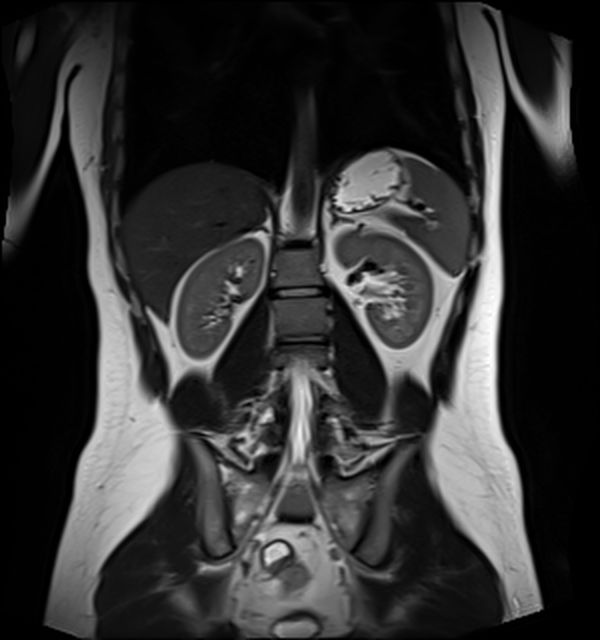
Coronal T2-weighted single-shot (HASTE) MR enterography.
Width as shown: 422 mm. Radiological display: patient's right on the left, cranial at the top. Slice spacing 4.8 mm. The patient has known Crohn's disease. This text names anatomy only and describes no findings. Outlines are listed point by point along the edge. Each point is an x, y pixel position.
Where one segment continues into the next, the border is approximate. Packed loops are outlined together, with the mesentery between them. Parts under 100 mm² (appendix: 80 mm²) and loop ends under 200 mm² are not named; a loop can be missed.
The slice passes through the stomach on the left side, the sigmoid colon and the rectum.
{"stomach": "outline (374, 148) (385, 148) (397, 156) (403, 166) (403, 185) (379, 207) (359, 213) (338, 213) (330, 203) (336, 170) (346, 160)", "sigmoid colon": "outline (276, 538) (287, 540) (293, 546) (295, 559) (276, 565) (271, 570) (275, 576) (272, 577) (260, 567) (260, 548)", "rectum": "outline (294, 610) (309, 610) (317, 614) (323, 624) (321, 633) (313, 639) (274, 639) (270, 635) (274, 620); outline (288, 560) (297, 560) (305, 566) (309, 574) (307, 583) (293, 591) (284, 591) (282, 582) (272, 573) (276, 566)"}